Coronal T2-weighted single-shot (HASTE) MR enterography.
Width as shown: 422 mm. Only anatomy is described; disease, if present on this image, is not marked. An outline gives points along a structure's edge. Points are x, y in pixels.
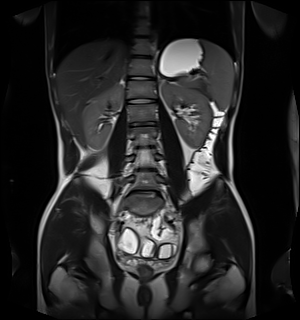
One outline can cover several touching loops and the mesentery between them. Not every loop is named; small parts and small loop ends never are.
Bowel segments:
- Stomach: outline 177,38 198,39 204,49 204,57 201,63 201,67 190,74 176,77 165,77 158,71 158,60 163,48 170,41
- Small intestine (jejunum and ileum): outline 158,215 160,216 161,222 164,225 170,227 174,231 172,237 162,240 156,240 151,235 150,231 153,227 152,220
- Descending colon: outline 210,100 213,100 216,103 217,107 221,111 224,111 225,115 213,143 212,158 208,170 208,184 202,190 195,194 192,194 189,186 189,177 186,171 186,167 193,152 202,146 207,134 211,128 211,121 213,116 212,110 209,105
- Sigmoid colon: outline 126,227 132,228 138,234 140,239 139,247 134,254 127,254 117,246 118,237; outline 145,237 150,238 157,246 161,243 167,242 175,244 177,246 176,254 173,257 165,260 156,258 142,258 140,255 140,249
- Rectum: outline 142,264 148,265 153,270 152,274 148,278 144,279 139,275 137,267